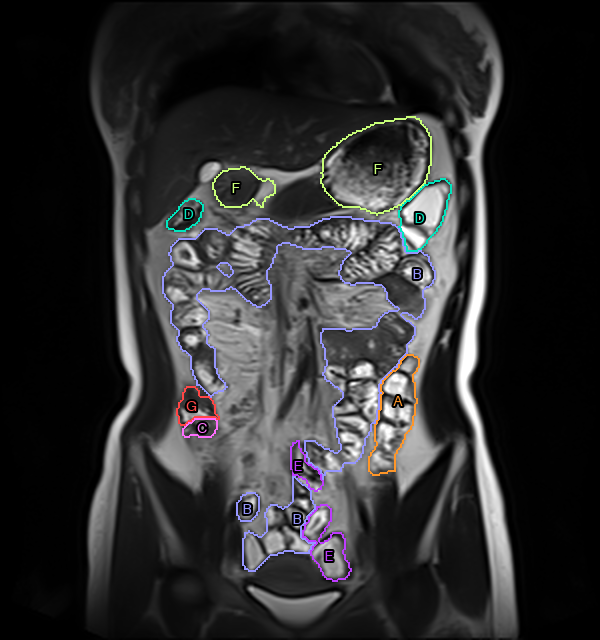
MR enterography, coronal T2-weighted HASTE, with lettered outlines.
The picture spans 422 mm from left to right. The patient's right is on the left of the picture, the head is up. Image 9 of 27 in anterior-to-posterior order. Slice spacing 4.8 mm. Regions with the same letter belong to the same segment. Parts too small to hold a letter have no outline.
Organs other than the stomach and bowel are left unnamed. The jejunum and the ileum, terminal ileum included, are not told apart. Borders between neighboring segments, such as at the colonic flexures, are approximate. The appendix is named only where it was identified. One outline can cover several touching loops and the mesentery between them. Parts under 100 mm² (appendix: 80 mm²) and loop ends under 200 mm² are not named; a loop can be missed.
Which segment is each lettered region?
A: descending colon
B: small bowel
C: cecum
D: transverse colon
E: sigmoid colon
F: stomach
G: ascending colon